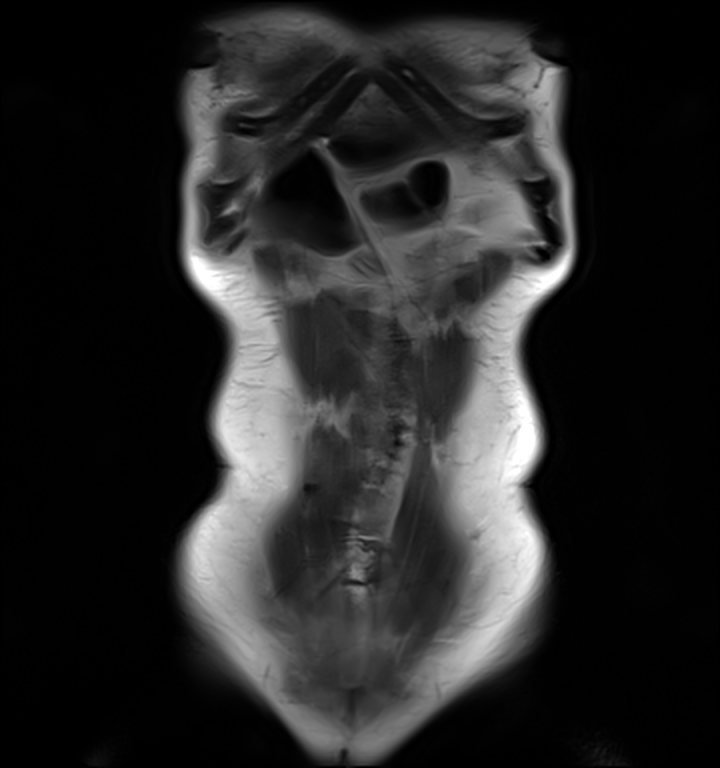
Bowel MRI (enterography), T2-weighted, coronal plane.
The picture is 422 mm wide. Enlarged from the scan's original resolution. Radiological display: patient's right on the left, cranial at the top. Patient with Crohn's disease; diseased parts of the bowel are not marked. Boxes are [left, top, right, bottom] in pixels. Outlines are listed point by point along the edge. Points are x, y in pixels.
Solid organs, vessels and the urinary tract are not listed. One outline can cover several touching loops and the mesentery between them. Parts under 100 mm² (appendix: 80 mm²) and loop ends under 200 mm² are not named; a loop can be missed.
The slice passes through the stomach and the transverse colon on both sides of the midline.
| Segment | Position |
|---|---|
| stomach | box [328, 118, 433, 173] |
| transverse colon | box [260, 150, 361, 255]; box [362, 162, 449, 231] |